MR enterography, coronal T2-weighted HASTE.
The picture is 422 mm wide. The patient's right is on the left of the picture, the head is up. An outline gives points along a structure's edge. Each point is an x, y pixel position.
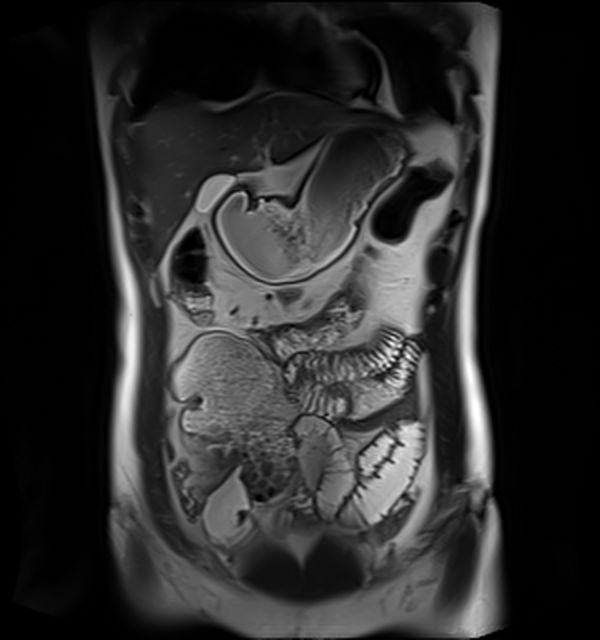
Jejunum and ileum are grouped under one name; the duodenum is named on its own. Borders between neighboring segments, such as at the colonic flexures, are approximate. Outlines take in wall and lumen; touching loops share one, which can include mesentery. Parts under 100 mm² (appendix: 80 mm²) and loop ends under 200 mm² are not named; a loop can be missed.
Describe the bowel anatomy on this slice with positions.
The stomach is seen at outline 354,120 387,122 403,134 411,148 411,157 401,175 375,198 367,210 355,243 331,267 299,283 268,285 246,275 230,261 214,235 210,214 216,202 232,186 242,182 253,184 258,196 293,196 324,140 342,124.
The small intestine (jejunum and ileum) lies at outline 380,326 393,326 408,336 415,336 423,348 417,364 417,393 427,435 425,455 411,487 379,523 364,527 359,533 348,531 337,523 320,523 309,529 290,529 285,533 274,531 272,514 286,495 282,491 269,500 267,507 255,512 261,543 251,555 226,553 214,547 204,535 200,522 190,521 182,511 172,481 172,468 178,460 189,464 189,479 204,488 217,484 222,477 214,471 202,442 178,427 178,416 186,404 172,397 168,376 182,359 186,346 200,332 219,328 245,340 252,350 279,364 300,354 333,352 369,342, minus the area inside outline 368,382 383,388 393,399 363,417 356,417 354,398 366,389, outline 278,394 282,400 297,408 297,415 291,421 272,415 272,408 280,403, outline 378,428 379,431 355,455 350,453 346,445 346,432 371,432 and outline 306,438 321,440 325,446 325,461 313,489 306,485 296,455 302,440.
The transverse colon appears in 3 parts: outline 190,226 199,226 207,242 207,283 213,288 213,321 209,325 194,323 184,306 170,293 170,252; outline 368,244 379,248 381,259 369,266 363,278 363,287 369,296 365,321 349,333 338,335 317,353 294,353 283,361 276,361 269,353 264,353 248,337 248,328 263,330 266,326 295,322 317,312 326,296 339,290 340,284 348,277 350,258; outline 432,158 443,158 451,166 453,179 447,189 417,210 411,233 403,243 386,245 376,241 368,227 376,204 404,177 410,166 427,164.
The sigmoid colon occupies outline 412,488 421,492 421,499 413,506 407,521 385,541 364,541 360,532 364,528 377,528 383,524 398,505 398,500.